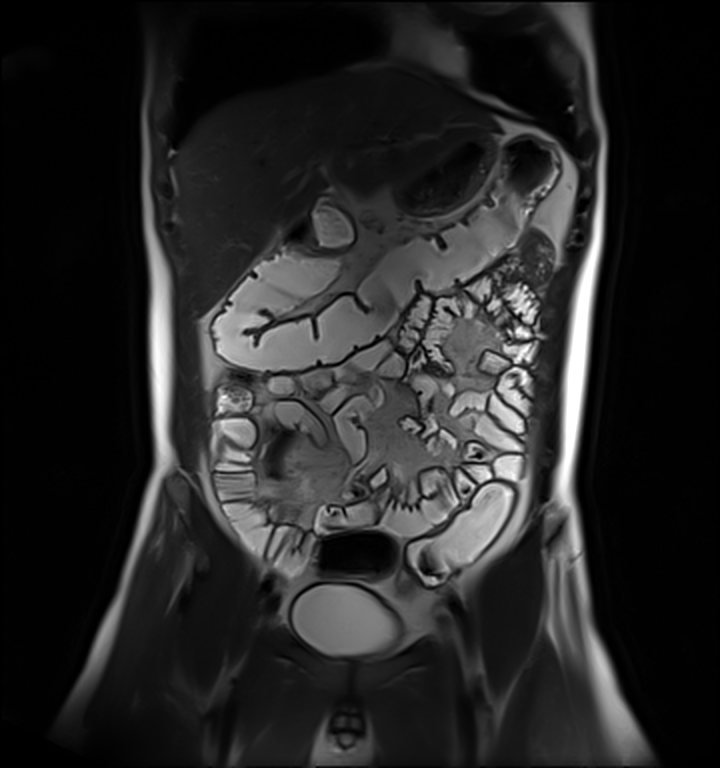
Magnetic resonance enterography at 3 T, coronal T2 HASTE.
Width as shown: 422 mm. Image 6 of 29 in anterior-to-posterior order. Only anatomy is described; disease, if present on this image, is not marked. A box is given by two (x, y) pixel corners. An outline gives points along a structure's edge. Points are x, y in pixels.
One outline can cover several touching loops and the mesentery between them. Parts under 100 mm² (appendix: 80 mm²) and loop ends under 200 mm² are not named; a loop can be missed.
Seen on this image: the stomach on the left side, the small intestine (jejunum and ileum) on both sides, the cecum on the right side, the ascending colon on the right side, the transverse colon on both sides, the descending colon on the left side and the sigmoid colon.
The stomach occupies box (392, 136)-(497, 217).
Small intestine (jejunum and ileum): outline (528, 228) (541, 230) (553, 242) (555, 267) (541, 304) (541, 349) (523, 477) (517, 481) (499, 477) (484, 481) (441, 529) (407, 541) (396, 539) (383, 529) (359, 527) (322, 535) (315, 540) (311, 561) (299, 577) (284, 577) (248, 553) (218, 507) (208, 464) (210, 468) (217, 466) (228, 448) (245, 452) (258, 445) (270, 403) (270, 394) (260, 381) (262, 376) (299, 374) (345, 362) (358, 350) (379, 342) (400, 321) (416, 296) (447, 294) (469, 284) (511, 252), excluding the area inside outline (458, 322) (475, 322) (493, 328) (497, 345) (482, 349) (475, 360) (475, 369) (493, 382) (489, 389) (460, 389) (456, 385) (456, 364) (446, 355) (444, 344), outline (386, 384) (405, 386) (413, 396) (413, 411) (400, 415) (397, 427) (415, 438) (432, 458) (443, 460) (453, 454) (457, 456) (457, 463) (422, 467) (411, 479) (400, 479) (385, 463) (366, 469) (364, 462) (370, 451) (370, 436) (364, 420) (386, 403), outline (438, 398) (445, 400) (445, 413) (471, 432) (469, 439) (462, 441) (451, 429) (448, 429) (438, 421) (436, 417) (436, 402) and outline (322, 416) (329, 420) (331, 433) (349, 462) (349, 471) (339, 501) (318, 503) (304, 527) (295, 519) (286, 519) (286, 510) (279, 501) (260, 495) (256, 464) (263, 460) (267, 479) (283, 482) (286, 466) (282, 452) (292, 445) (294, 434) (307, 436) (316, 446) (323, 446) (330, 439).
The cecum occupies outline (242, 416) (251, 416) (255, 420) (259, 430) (257, 445) (245, 451) (228, 447) (217, 465) (210, 467) (206, 459) (206, 434) (212, 422) (218, 418).
The ascending colon lies at box (210, 368)-(257, 425).
The transverse colon occupies outline (526, 132) (541, 136) (555, 148) (555, 187) (537, 206) (517, 245) (469, 283) (447, 293) (416, 295) (379, 341) (335, 365) (299, 373) (254, 373) (222, 361) (212, 351) (208, 335) (212, 316) (252, 266) (282, 245) (286, 222) (305, 214) (314, 196) (329, 194) (347, 208) (357, 224) (357, 241) (341, 254) (341, 269) (333, 285) (298, 307) (292, 316) (315, 316) (336, 296) (353, 292) (360, 278) (390, 246) (414, 234) (435, 232) (459, 218) (486, 195) (500, 173) (504, 144) (512, 136).
The descending colon lies at outline (496, 478) (517, 486) (515, 511) (499, 539) (473, 565) (458, 571) (448, 563) (438, 530) (468, 503) (478, 486).
The sigmoid colon lies at box (314, 528)-(461, 597).